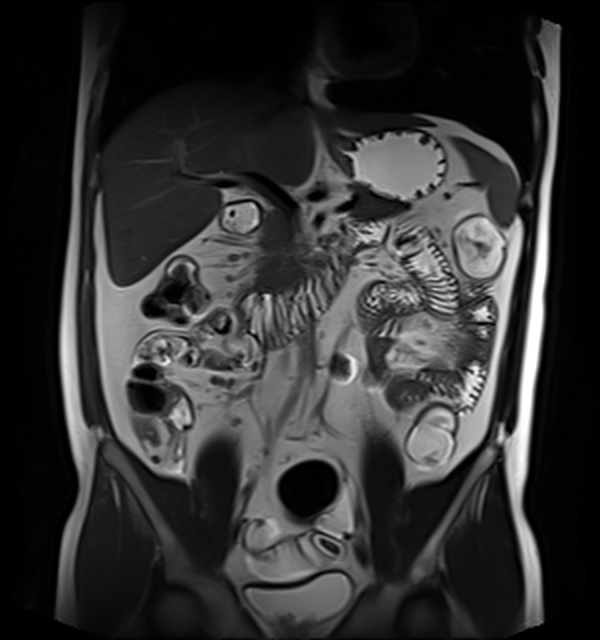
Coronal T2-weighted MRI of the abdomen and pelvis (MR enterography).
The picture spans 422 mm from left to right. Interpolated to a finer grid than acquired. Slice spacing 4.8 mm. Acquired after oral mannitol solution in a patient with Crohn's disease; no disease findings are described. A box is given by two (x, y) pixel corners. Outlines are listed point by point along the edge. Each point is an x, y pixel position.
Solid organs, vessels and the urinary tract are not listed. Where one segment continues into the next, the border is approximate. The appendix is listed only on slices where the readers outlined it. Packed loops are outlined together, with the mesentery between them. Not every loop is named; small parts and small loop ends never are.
The slice passes through the stomach on the patient's left, the duodenum on both sides of the midline, the small intestine on both sides of the midline, the cecum on the patient's right, the ascending colon on the patient's right, the transverse colon on the patient's right, the descending colon on the patient's left and the sigmoid colon.
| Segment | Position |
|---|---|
| stomach | box (330, 126)-(447, 203) |
| duodenum | box (218, 198)-(265, 235); outline (348, 220) (361, 224) (361, 243) (349, 260) (353, 271) (343, 284) (339, 299) (315, 325) (289, 345) (262, 351) (234, 315) (236, 296) (244, 288) (268, 292) (289, 290) (302, 277) (306, 258) (318, 247) (320, 238) (334, 232) (339, 234) |
| small intestine | outline (214, 308) (231, 312) (243, 331) (261, 348) (263, 355) (253, 367) (212, 371) (201, 365) (186, 367) (174, 361) (167, 369) (157, 363) (140, 363) (130, 371) (134, 346) (146, 332) (154, 328) (171, 330) (174, 326) (187, 326), not counting the area inside outline (214, 338) (221, 338) (221, 347) (223, 348) (221, 351) (206, 347) (206, 344); outline (166, 380) (185, 390) (193, 402) (195, 414) (193, 427) (183, 436) (185, 471) (181, 475) (170, 471) (174, 448) (170, 441) (170, 432) (161, 419) (155, 424) (161, 438) (157, 447) (144, 447) (132, 427) (132, 418) (139, 418) (142, 414) (157, 418) (168, 411); outline (342, 494) (349, 494) (353, 500) (355, 529) (343, 540) (343, 551) (335, 559) (326, 561) (315, 573) (295, 581) (264, 581) (248, 571) (244, 561) (246, 550) (242, 547) (242, 532) (248, 520) (275, 518) (282, 536) (297, 536) (311, 530) (314, 522); outline (368, 220) (425, 226) (445, 254) (453, 275) (462, 284) (473, 282) (487, 286) (495, 300) (497, 323) (487, 379) (471, 411) (458, 413) (443, 397) (420, 401) (407, 411) (394, 411) (386, 403) (386, 380) (368, 365) (366, 330) (358, 315) (358, 296) (364, 286) (374, 280) (401, 282) (408, 279) (408, 274) (383, 245) (360, 247) (362, 222), not counting the area inside outline (420, 310) (449, 318) (453, 333) (441, 355) (413, 373) (396, 371) (390, 367) (388, 356) (394, 345) (398, 320) |
| cecum | box (122, 364)-(167, 417) |
| ascending colon | box (140, 274)-(211, 327) |
| transverse colon | box (160, 254)-(199, 281) |
| descending colon | box (450, 210)-(507, 283) |
| sigmoid colon | box (276, 458)-(339, 525); box (328, 352)-(357, 387); box (362, 370)-(383, 393); box (404, 402)-(459, 471) |